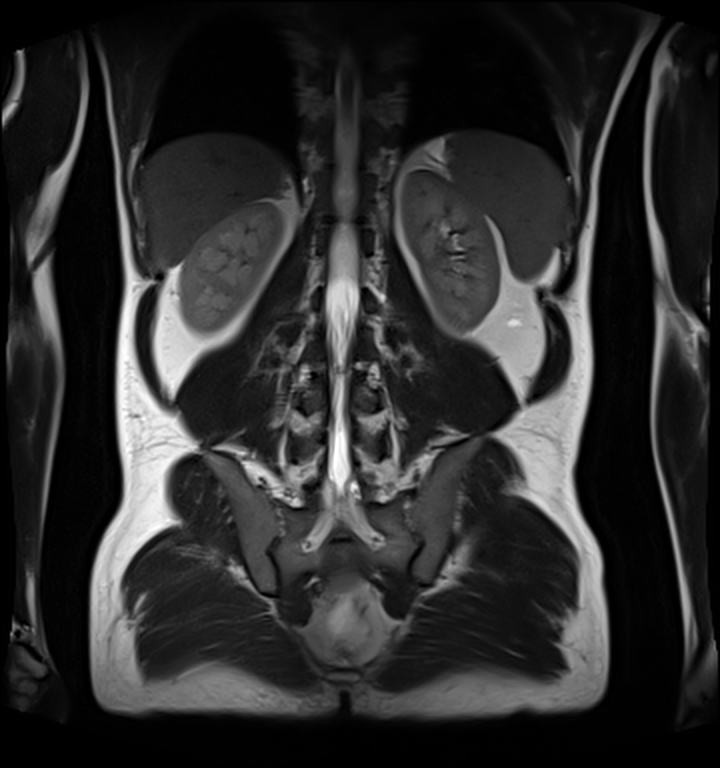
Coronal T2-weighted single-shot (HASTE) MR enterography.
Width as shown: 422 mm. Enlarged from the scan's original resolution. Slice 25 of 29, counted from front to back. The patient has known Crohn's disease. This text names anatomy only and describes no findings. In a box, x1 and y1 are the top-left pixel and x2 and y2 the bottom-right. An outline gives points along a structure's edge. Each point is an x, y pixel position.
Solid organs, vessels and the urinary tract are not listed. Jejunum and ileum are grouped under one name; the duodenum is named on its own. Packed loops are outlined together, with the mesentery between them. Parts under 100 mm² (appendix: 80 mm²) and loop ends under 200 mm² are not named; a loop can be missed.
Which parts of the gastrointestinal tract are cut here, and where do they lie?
The stomach occupies box x1=424 y1=136 x2=447 y2=169.
The rectum lies at box x1=324 y1=596 x2=371 y2=651.